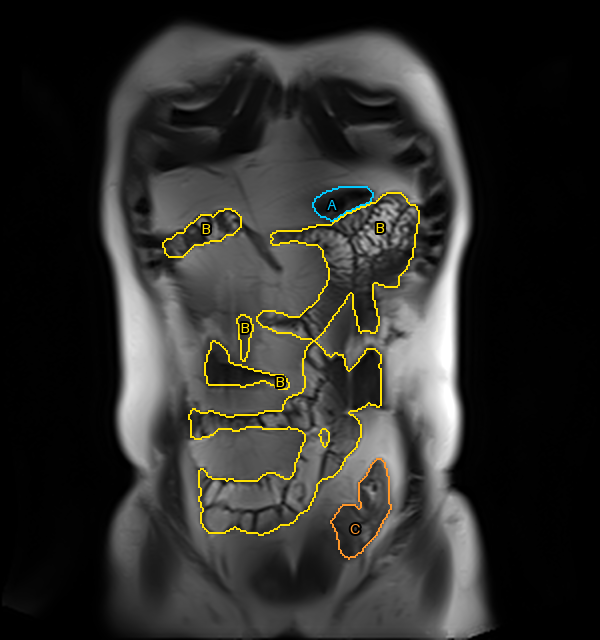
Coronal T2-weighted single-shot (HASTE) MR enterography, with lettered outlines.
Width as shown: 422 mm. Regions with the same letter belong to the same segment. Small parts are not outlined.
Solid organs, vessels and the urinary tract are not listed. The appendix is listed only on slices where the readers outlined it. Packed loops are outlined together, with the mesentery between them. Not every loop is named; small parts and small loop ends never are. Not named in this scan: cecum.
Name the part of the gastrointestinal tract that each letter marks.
A: transverse colon
B: small intestine
C: sigmoid colon